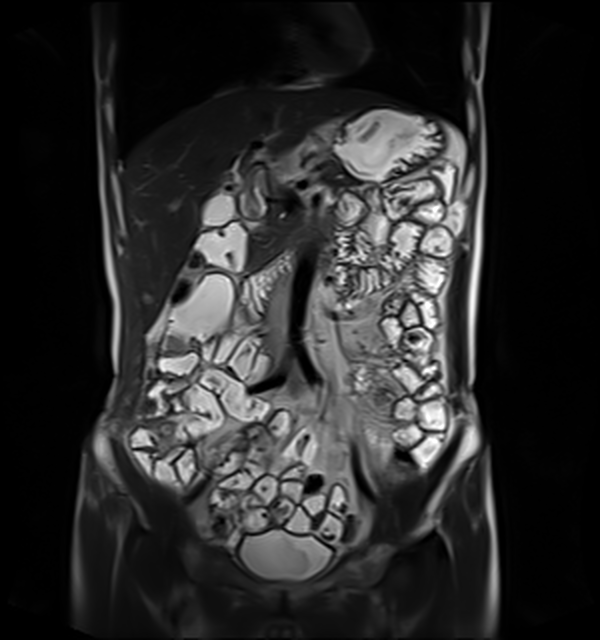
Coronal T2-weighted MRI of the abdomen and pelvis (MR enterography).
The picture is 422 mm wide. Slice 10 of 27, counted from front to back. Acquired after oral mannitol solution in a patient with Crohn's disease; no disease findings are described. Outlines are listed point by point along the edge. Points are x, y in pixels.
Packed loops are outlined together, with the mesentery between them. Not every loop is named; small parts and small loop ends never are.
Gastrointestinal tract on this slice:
- Stomach: outline 368,108 417,112 439,122 447,136 443,155 395,183 380,185 354,179 332,155 330,142 332,134 344,120
- Duodenum: outline 250,186 259,188 269,202 269,215 263,221 248,221 236,213 234,196; outline 294,238 299,240 299,251 293,271 275,284 261,321 248,323 236,301 240,280 277,254 286,240; outline 342,190 353,190 367,198 371,211 355,227 331,230 333,263 324,269 318,263 318,240 312,228
- Small bowel: outline 250,332 261,336 261,349 271,360 267,373 251,386 251,391 265,398 274,408 289,410 293,431 309,428 319,442 317,455 305,470 303,493 313,496 327,492 336,482 347,490 341,543 322,541 309,533 294,535 281,527 270,527 263,533 246,533 235,547 226,547 212,533 208,494 216,485 213,479 201,485 176,489 146,475 130,453 128,434 136,425 138,406 141,404 139,409 146,420 161,420 170,409 166,394 171,396 183,392 206,364 225,364 240,338, minus the area inside outline 226,418 241,424 239,439 219,463 209,469 202,469 198,463 196,446 208,434 219,430 and outline 278,440 285,440 279,454 285,465 279,469 274,469 270,461 270,448; outline 428,176 437,178 443,188 441,199 447,206 443,223 453,234 453,251 449,256 445,285 437,296 441,323 435,332 433,350 441,364 449,423 429,467 422,469 414,461 413,451 394,447 392,432 396,424 374,407 369,395 352,395 350,391 350,372 354,364 378,363 378,352 384,345 378,329 382,296 374,293 364,297 351,311 346,311 326,279 326,270 334,263 334,240 338,234 359,226 372,211 370,200 358,192 366,188 385,190 392,184 419,182, minus the area inside outline 374,212 385,214 391,222 391,231 385,245 376,245 372,236 362,227 364,220 and outline 386,376 391,376 401,386 403,390 401,395 398,395 384,383
- Cecum: outline 146,390 157,390 167,396 167,415 161,419 144,417 140,406
- Ascending colon: outline 162,332 181,338 199,354 199,365 185,389 171,395 157,389 144,391 146,384 142,379 144,372 153,370 156,365 158,338; outline 180,280 189,282 191,291 183,301 174,303 168,296 174,284; outline 192,254 201,256 201,259 203,260 201,267 188,269 186,260 188,259 188,256 191,256
- Transverse colon: outline 234,218 249,232 245,267 233,276 233,319 241,333 229,355 221,363 212,363 200,359 198,350 181,337 164,333 164,316 168,302 179,304 192,291 189,281 176,281 184,262 188,270 201,268 204,263 197,253 186,259 196,234; outline 374,212 389,220 389,229 383,245 376,245 372,234 364,231 362,227 364,220
- Descending colon: outline 448,160 457,164 455,203 451,207 444,203 446,182 428,173 432,166 443,166
- Sigmoid colon: outline 308,474 321,474 325,478 323,487 313,495 304,493 304,480; outline 348,516 355,516 359,520 357,524 359,533 355,537 350,535 342,541 340,538 344,533 344,522; outline 398,448 405,448 411,459 421,466 419,473 404,471 394,463 394,452